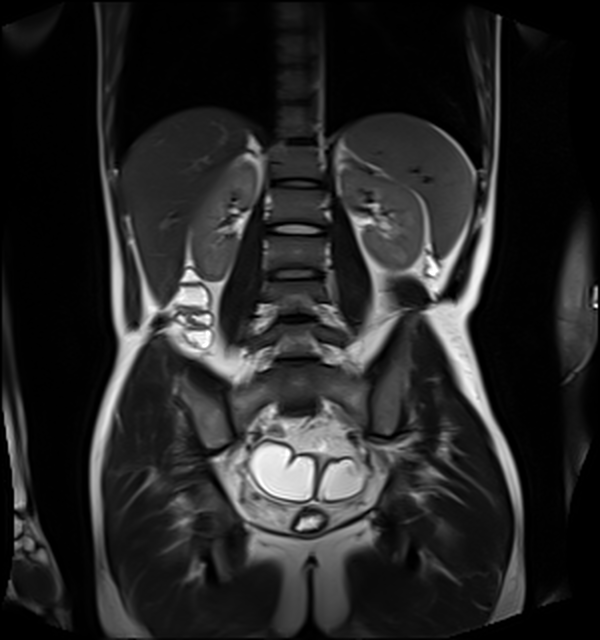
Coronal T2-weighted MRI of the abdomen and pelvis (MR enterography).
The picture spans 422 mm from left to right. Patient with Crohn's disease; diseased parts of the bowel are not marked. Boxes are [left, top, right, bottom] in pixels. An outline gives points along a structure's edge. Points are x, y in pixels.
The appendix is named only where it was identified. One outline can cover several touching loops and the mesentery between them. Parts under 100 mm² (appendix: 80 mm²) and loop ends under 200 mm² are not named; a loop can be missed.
Seen on this image: the ascending colon on the right side, the descending colon on the left side, the sigmoid colon on both sides and the rectum.
The ascending colon lies at box [164, 264, 213, 345].
The descending colon occupies box [422, 242, 441, 277].
Sigmoid colon: box [246, 442, 369, 503].
The rectum lies at box [290, 506, 327, 535].